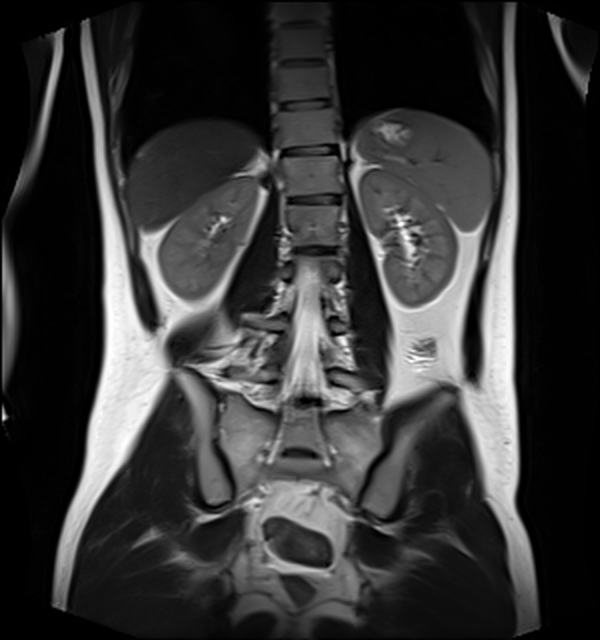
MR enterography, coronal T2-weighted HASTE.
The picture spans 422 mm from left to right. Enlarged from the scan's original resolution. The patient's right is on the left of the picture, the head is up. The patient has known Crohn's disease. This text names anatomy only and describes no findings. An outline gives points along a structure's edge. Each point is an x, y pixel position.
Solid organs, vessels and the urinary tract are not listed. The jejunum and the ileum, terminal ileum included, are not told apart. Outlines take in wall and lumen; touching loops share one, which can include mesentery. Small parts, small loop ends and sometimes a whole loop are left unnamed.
Seen on this image: the stomach on the left side, the small bowel on the left side, the sigmoid colon and the rectum.
Bowel segments:
- Stomach: outline 378,122 403,122 411,126 411,139 403,145 382,141 372,131 372,126
- Small bowel: outline 426,336 437,340 437,361 421,371 412,371 404,363 406,350 414,338 419,340
- Sigmoid colon: outline 270,516 285,516 313,530 313,565 294,565 270,551 260,533 262,522
- Rectum: outline 280,574 299,574 309,578 317,588 315,597 298,609 276,579; outline 314,530 321,530 331,540 335,552 335,561 331,567 320,569 312,563